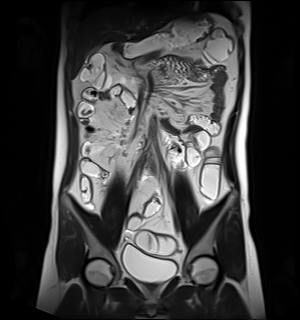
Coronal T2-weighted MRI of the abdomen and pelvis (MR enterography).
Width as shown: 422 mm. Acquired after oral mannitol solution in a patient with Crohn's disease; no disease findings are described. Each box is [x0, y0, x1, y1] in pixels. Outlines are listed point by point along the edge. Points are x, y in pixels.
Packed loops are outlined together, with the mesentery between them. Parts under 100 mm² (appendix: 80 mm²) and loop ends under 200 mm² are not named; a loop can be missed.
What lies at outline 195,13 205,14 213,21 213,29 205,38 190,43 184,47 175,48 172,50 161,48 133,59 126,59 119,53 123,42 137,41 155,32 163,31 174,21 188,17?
Stomach.
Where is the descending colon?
Box [199, 147, 221, 185].
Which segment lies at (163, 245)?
Sigmoid colon.
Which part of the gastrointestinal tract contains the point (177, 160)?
Small bowel.
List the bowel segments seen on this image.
This slice shows the stomach on both sides of the midline, the small bowel on both sides of the midline, the transverse colon on both sides of the midline, the descending colon on the patient's left and the sigmoid colon.